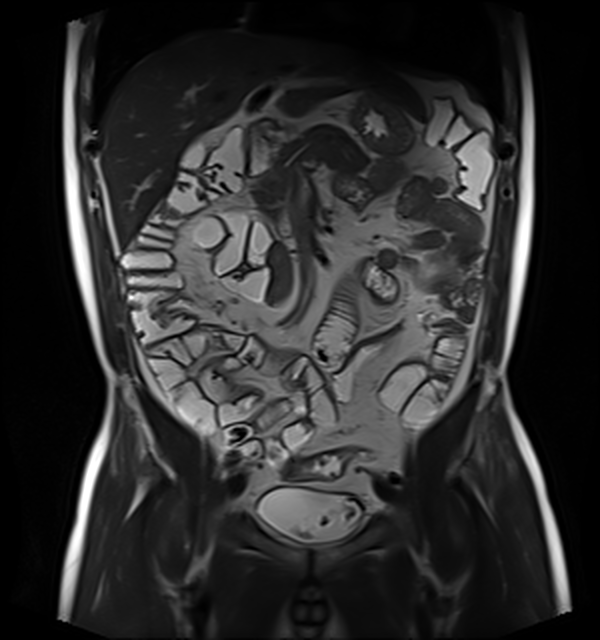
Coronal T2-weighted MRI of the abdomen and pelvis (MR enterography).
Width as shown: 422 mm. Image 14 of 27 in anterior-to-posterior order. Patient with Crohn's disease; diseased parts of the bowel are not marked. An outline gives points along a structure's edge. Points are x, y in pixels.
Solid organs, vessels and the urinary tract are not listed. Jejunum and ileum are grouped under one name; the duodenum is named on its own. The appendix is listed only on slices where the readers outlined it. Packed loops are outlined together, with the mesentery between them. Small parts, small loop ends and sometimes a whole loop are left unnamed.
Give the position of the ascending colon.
Outline 232,124 239,124 245,130 243,155 247,158 247,169 243,187 237,193 222,195 177,226 179,235 171,251 177,260 175,269 185,276 187,287 181,295 174,293 169,301 154,307 149,319 130,323 118,256 130,247 148,216 172,187 176,176 180,172 195,174.
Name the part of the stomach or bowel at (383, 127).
Stomach.
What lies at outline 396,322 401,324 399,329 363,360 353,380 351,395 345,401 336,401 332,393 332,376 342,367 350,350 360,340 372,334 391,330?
Sigmoid colon.
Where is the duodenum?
Outline 266,116 275,118 280,126 289,126 297,133 291,139 284,139 275,153 271,154 271,165 267,171 257,177 250,177 246,157 246,126.
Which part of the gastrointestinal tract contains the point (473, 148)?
Descending colon.
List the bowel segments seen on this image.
Seen on this image: the stomach on the left side, the duodenum, the small bowel on both sides, the cecum on the right side, the ascending colon on the right side, the transverse colon on the left side, the descending colon on the left side and the sigmoid colon.